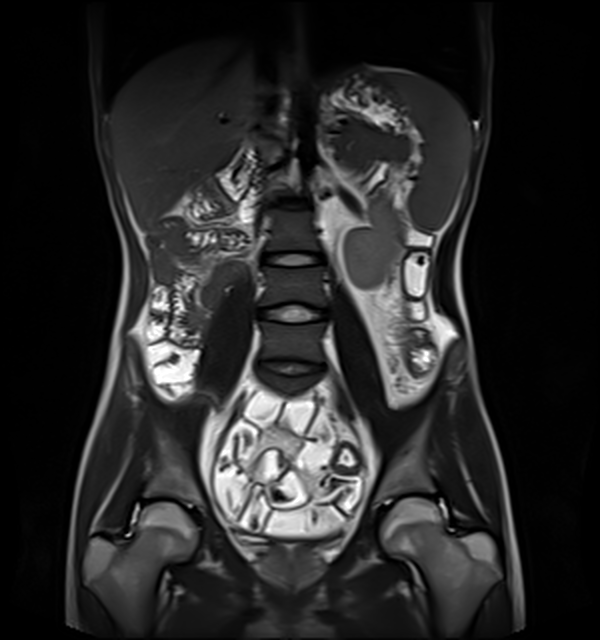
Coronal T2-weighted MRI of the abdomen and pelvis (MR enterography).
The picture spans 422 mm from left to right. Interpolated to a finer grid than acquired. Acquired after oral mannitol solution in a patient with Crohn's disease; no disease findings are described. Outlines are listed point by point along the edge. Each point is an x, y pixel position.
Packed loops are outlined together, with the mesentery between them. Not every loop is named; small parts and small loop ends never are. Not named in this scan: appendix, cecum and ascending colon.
Stomach, 2 separate parts: outline 356,70 367,72 389,88 411,120 405,133 384,133 357,115 338,111 328,103 328,92; outline 380,162 389,166 389,177 379,193 373,197 358,193 356,184.
The duodenum occupies outline 244,142 253,142 261,152 263,195 257,206 257,217 249,223 240,221 238,200 216,181 216,176 222,173 222,168.
The small bowel lies in 2 separate regions: outline 216,174 215,181 223,186 223,191 237,200 237,227 247,232 251,241 237,258 243,264 241,273 211,310 205,324 193,389 177,401 164,401 158,395 146,363 148,344 144,339 144,328 148,316 144,308 148,292 154,285 148,236 160,231 162,220 183,216 192,192 213,180, not counting the area inside outline 174,258 177,258 184,266 195,266 196,268 201,268 202,266 213,267 211,268 211,273 205,280 205,283 200,283 200,278 196,275 196,272 193,269 180,267 174,261; outline 260,388 284,398 301,398 315,392 323,400 323,407 329,412 337,434 329,471 338,476 359,474 363,480 361,499 353,513 321,533 270,535 246,529 235,519 230,519 214,497 210,472 218,442 224,430 242,413 250,394, not counting the area inside outline 272,426 301,438 295,455 288,457 279,447 266,447 252,459 262,430.
Descending colon: outline 404,218 416,228 435,236 427,288 429,315 423,325 431,332 439,357 427,373 417,377 410,373 402,355 402,348 408,341 406,334 412,327 402,315 402,302 398,297 398,270 406,253 400,239.
The sigmoid colon is seen at outline 342,440 351,442 363,458 363,467 357,473 342,475 332,469 334,448.